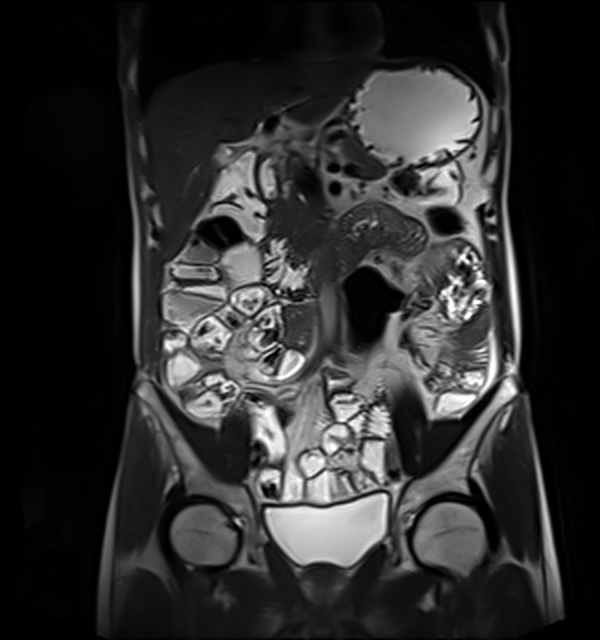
MR enterography, coronal T2-weighted HASTE.
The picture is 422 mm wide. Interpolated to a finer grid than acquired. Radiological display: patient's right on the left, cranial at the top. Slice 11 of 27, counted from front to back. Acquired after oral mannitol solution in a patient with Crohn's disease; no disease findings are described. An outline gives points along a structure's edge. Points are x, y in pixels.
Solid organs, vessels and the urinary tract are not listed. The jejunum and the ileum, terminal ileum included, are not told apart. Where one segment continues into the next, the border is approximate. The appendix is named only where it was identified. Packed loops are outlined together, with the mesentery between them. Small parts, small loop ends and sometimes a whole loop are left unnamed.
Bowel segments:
- Stomach: outline (414, 64) (443, 66) (463, 76) (481, 98) (481, 131) (477, 139) (453, 159) (431, 167) (386, 169) (362, 149) (346, 123) (344, 108) (358, 84) (374, 68) (403, 68)
- Duodenum: outline (258, 154) (267, 154) (273, 158) (281, 178) (281, 195) (269, 205) (258, 185); outline (364, 202) (379, 206) (381, 227) (367, 240) (363, 259) (339, 283) (324, 285) (317, 297) (310, 297) (307, 301) (292, 301) (278, 297) (262, 281) (260, 246) (264, 238) (272, 234) (287, 236) (295, 257) (307, 260) (308, 252) (323, 246) (338, 229) (338, 218) (346, 210)
- Small intestine: outline (260, 280) (281, 298) (282, 306) (299, 302) (309, 308) (309, 347) (303, 352) (307, 354) (307, 365) (293, 379) (283, 382) (297, 386) (301, 395) (291, 401) (275, 402) (291, 414) (283, 428) (287, 436) (285, 471) (290, 478) (297, 476) (292, 460) (302, 450) (318, 445) (322, 428) (316, 425) (316, 420) (326, 409) (326, 400) (350, 390) (369, 400) (376, 384) (387, 384) (389, 423) (393, 426) (393, 439) (387, 451) (391, 456) (393, 483) (379, 493) (360, 495) (353, 501) (334, 501) (329, 505) (310, 505) (305, 501) (264, 503) (254, 489) (256, 470) (250, 467) (250, 416) (243, 409) (232, 407) (219, 419) (194, 419) (180, 403) (180, 388) (170, 389) (166, 385) (162, 359) (164, 338) (160, 328) (164, 324) (175, 324) (191, 332) (202, 318) (228, 299) (230, 292) (247, 288), not counting the area inside outline (234, 336) (237, 342) (235, 361) (243, 368) (245, 374) (243, 383) (239, 379) (230, 377) (224, 371) (224, 352) (228, 349); outline (380, 204) (389, 204) (417, 218) (429, 234) (428, 248) (432, 242) (465, 238) (483, 256) (489, 280) (489, 365) (485, 383) (477, 391) (454, 385) (430, 393) (424, 387) (422, 378) (446, 347) (452, 326) (442, 321) (446, 317) (446, 306) (438, 301) (439, 293) (430, 297) (419, 289) (410, 291) (416, 281) (416, 268) (426, 255) (427, 247) (411, 259) (402, 259) (383, 243) (368, 243) (372, 234) (382, 227)
- Ascending colon: outline (252, 144) (257, 148) (257, 185) (269, 208) (265, 237) (261, 241) (236, 243) (219, 256) (215, 267) (221, 272) (221, 279) (229, 284) (227, 299) (221, 305) (191, 327) (164, 323) (160, 319) (160, 288) (170, 283) (168, 262) (178, 253) (196, 212) (210, 199) (208, 186) (214, 174)
- Transverse colon: outline (242, 242) (248, 248) (259, 242) (261, 273) (255, 283) (230, 291) (230, 284) (222, 279) (222, 272) (216, 266) (220, 263) (220, 256)
- Descending colon: outline (446, 160) (457, 160) (463, 168) (463, 199) (455, 207) (465, 220) (465, 229) (449, 237) (438, 235) (430, 227) (428, 216) (419, 205) (392, 197) (388, 191) (390, 176) (398, 168) (433, 168)
- Sigmoid colon: outline (322, 366) (345, 370) (353, 378) (351, 389) (345, 393) (334, 393) (326, 399) (320, 371); outline (356, 266) (371, 266) (404, 294) (417, 290) (431, 302) (427, 311) (420, 311) (413, 319) (398, 321) (398, 314) (392, 313) (383, 339) (371, 348) (375, 352) (371, 359) (354, 357) (344, 347) (344, 324) (348, 318) (342, 284); outline (406, 324) (409, 326) (409, 339) (425, 356) (429, 364) (427, 371) (420, 371) (414, 367) (410, 354) (398, 347) (402, 330); outline (454, 386) (477, 392) (475, 401) (459, 415) (436, 415) (432, 407) (434, 398) (442, 390)